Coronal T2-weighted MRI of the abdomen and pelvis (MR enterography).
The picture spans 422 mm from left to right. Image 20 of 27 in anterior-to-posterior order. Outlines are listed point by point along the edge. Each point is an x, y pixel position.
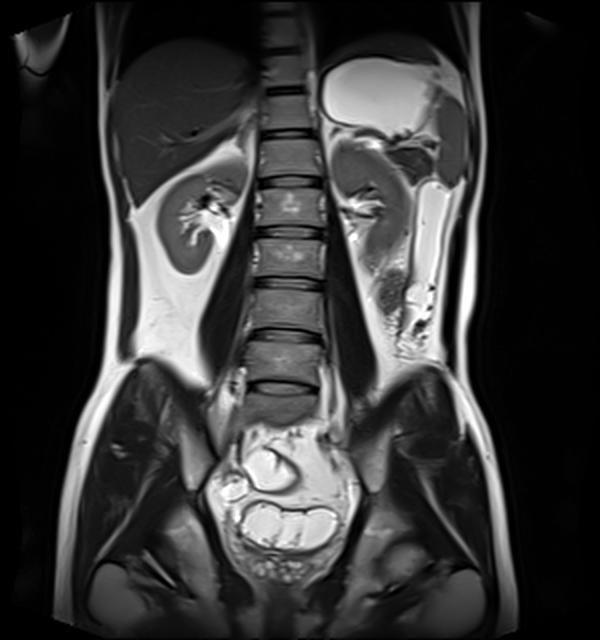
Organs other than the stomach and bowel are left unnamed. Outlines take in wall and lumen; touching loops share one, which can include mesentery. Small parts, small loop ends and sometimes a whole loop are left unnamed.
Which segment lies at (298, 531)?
Sigmoid colon.
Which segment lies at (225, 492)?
Small bowel.
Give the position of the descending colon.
Outline 428,178 441,180 453,192 453,199 445,224 435,305 427,326 427,345 406,359 398,355 396,332 402,319 402,292 408,275 408,252 414,231 416,188.
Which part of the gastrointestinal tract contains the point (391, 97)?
Stomach.
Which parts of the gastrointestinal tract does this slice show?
The slice passes through the stomach on the left side, the small bowel on both sides, the descending colon on the left side and the sigmoid colon on both sides.